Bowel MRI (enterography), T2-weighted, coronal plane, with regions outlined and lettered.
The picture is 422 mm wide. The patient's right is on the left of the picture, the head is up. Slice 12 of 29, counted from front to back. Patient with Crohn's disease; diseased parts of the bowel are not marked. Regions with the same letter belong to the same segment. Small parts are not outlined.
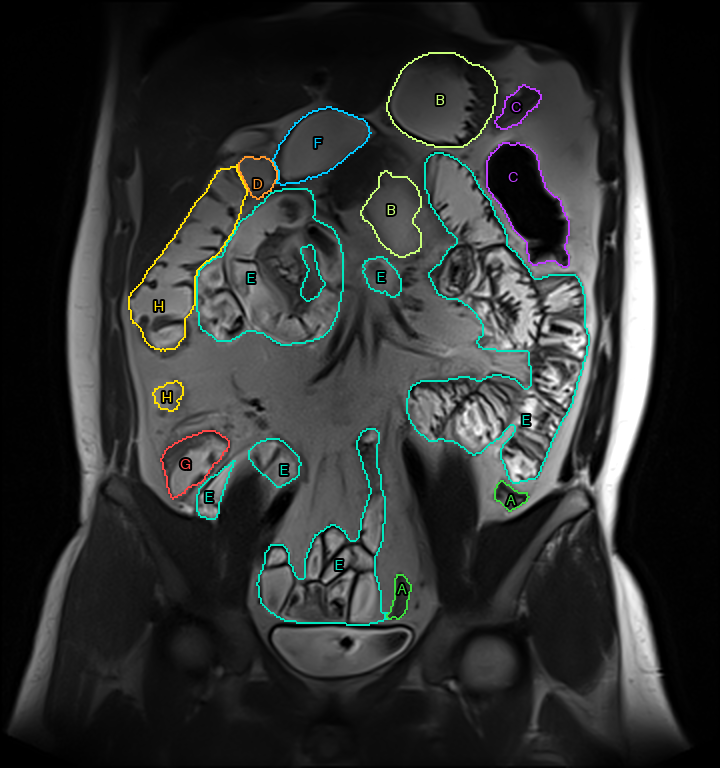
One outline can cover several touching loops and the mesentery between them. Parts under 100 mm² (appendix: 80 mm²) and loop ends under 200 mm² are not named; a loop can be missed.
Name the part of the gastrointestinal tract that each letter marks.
A: sigmoid colon
B: stomach
C: descending colon
D: transverse colon
E: jejunum/ileum
F: duodenum
G: cecum
H: ascending colon